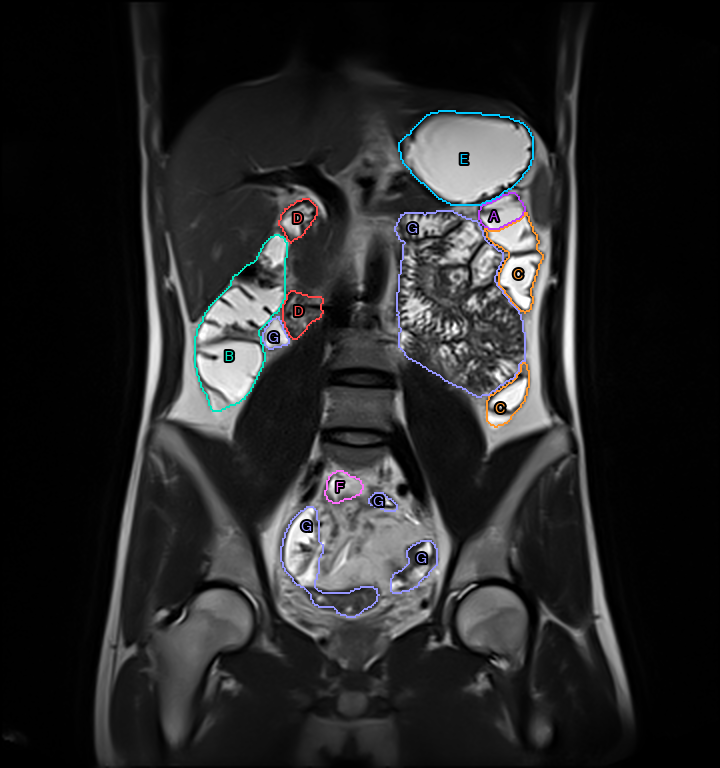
Magnetic resonance enterography at 3 T, coronal T2 HASTE, with regions outlined and lettered.
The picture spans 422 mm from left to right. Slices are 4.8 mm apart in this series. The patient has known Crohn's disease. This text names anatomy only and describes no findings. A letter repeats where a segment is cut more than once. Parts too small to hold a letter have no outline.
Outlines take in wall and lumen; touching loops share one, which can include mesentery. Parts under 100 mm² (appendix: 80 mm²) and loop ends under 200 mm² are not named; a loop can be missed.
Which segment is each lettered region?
A: transverse colon
B: ascending colon
C: descending colon
D: duodenum
E: stomach
F: sigmoid colon
G: jejunum/ileum